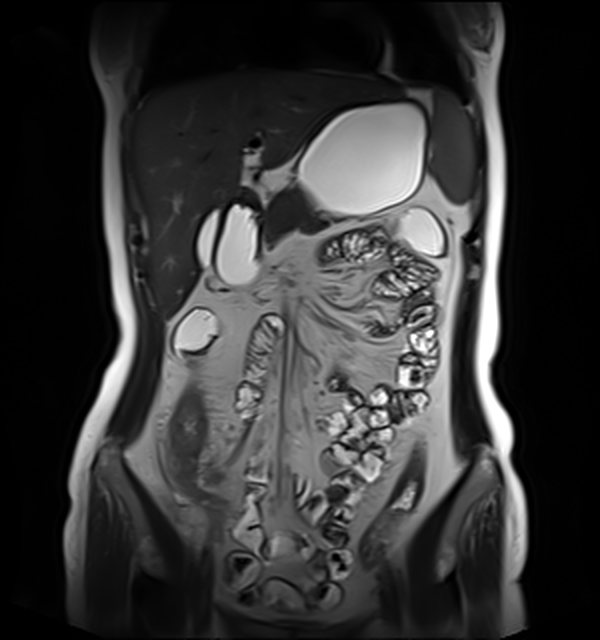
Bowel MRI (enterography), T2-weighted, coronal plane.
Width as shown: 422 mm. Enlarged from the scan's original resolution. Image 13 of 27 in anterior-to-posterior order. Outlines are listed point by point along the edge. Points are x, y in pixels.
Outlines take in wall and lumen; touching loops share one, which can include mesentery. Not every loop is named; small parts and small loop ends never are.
This slice shows the stomach on both sides, the small intestine on both sides, the cecum on the right side, the ascending colon on the right side, the transverse colon on both sides, the descending colon on the left side and the sigmoid colon on the left side.
Bowel segments:
- Stomach: outline 232,200 247,200 259,210 263,269 257,281 243,287 230,287 212,267 218,218 222,208; outline 402,98 417,100 425,108 429,120 425,175 417,193 399,205 367,217 328,219 320,215 310,196 294,179 294,164 306,142 332,114 344,108
- Small intestine: outline 370,224 383,224 392,244 413,252 441,272 435,284 435,301 439,306 435,325 441,353 437,371 425,388 431,399 423,413 412,417 405,429 395,432 393,441 387,446 387,467 377,481 366,485 361,492 361,499 355,506 355,517 347,526 347,547 353,552 355,561 347,579 341,582 343,601 329,611 312,609 303,613 280,613 261,605 244,605 238,601 237,593 220,587 218,568 228,550 244,549 230,537 230,526 244,509 246,462 255,456 269,470 267,493 259,502 263,531 268,536 301,534 307,536 314,546 323,548 320,528 306,525 294,507 294,478 307,478 318,492 328,485 328,476 320,469 318,458 334,438 320,431 316,420 339,410 344,394 330,391 326,380 341,372 347,383 364,396 378,384 396,387 396,366 404,353 402,348 406,345 408,330 400,327 393,335 375,339 364,331 364,326 372,320 393,322 402,309 401,301 374,297 370,293 372,280 382,270 391,268 390,262 385,257 365,265 320,265 318,261 318,248 322,242 346,230, not counting the area inside outline 288,554 297,554 305,562 305,573 309,580 305,585 300,587 279,575 272,575 258,583 264,573 262,562; outline 266,312 281,314 287,320 287,331 277,340 267,360 267,371 263,376 263,399 257,408 257,415 246,423 234,409 234,392 244,379 244,358 250,330 256,320
- Cecum: outline 170,444 184,450 195,450 199,454 197,481 189,493 184,493 178,487 172,475 170,454 166,451
- Ascending colon: outline 188,350 205,350 201,354 201,393 207,420 205,451 184,449 168,439 168,426 176,409 176,402 184,391 190,369 182,359
- Transverse colon: outline 194,306 205,306 215,314 219,335 207,349 188,349 183,357 174,357 168,349 170,334 176,322; outline 410,206 425,206 439,218 447,234 445,257 416,253 390,241 386,224
- Descending colon: outline 416,436 425,442 425,473 419,479 413,475 404,477 400,473 408,465 408,452 412,449 412,440
- Sigmoid colon: outline 400,474 404,478 413,476 416,480 425,474 423,493 415,509 404,515 391,532 389,545 381,559 371,571 366,571 356,561 356,540 384,505